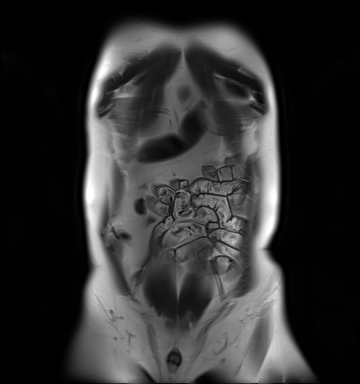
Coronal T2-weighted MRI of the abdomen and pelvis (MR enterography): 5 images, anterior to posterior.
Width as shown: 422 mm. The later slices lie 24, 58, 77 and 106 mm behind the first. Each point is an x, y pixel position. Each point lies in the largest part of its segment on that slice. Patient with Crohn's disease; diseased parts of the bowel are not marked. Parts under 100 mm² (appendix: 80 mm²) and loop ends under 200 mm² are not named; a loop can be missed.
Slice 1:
Small intestine (233, 241), transverse colon (170, 146).
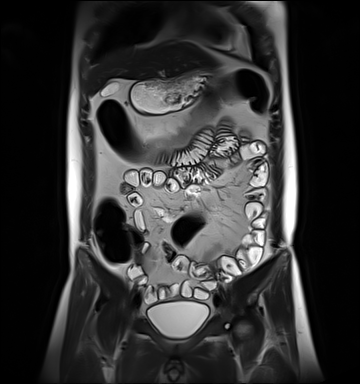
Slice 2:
Stomach (154, 96), small intestine (260, 239), cecum (114, 246), ascending colon (108, 214), transverse colon (114, 124), descending colon (259, 102), sigmoid colon (184, 229).
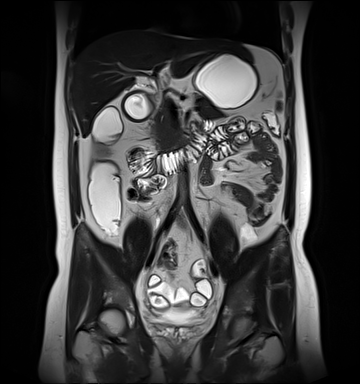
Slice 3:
Stomach (229, 82), duodenum (168, 164), small intestine (218, 136), ascending colon (104, 191), descending colon (271, 119), sigmoid colon (241, 194).
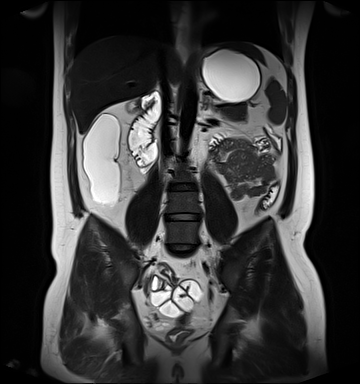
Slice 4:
Stomach (232, 76), duodenum (141, 142), small intestine (219, 137), ascending colon (100, 147), descending colon (268, 201), sigmoid colon (165, 269), rectum (176, 336).
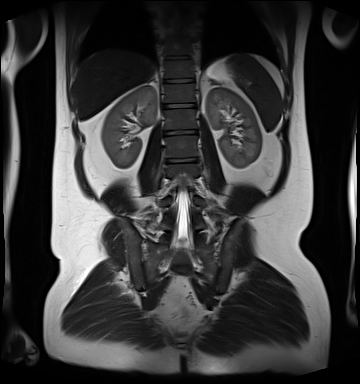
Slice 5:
Stomach (219, 71).
Course from stomach to rectum: stomach (slices 2, 3, 4 and 5); duodenum (slices 3 and 4); small intestine (slices 1, 2, 3 and 4); cecum (slice 2); ascending colon (slices 2, 3 and 4); transverse colon (slices 1 and 2); descending colon (slices 2, 3 and 4); sigmoid colon (slices 2, 3 and 4); rectum (slice 4).